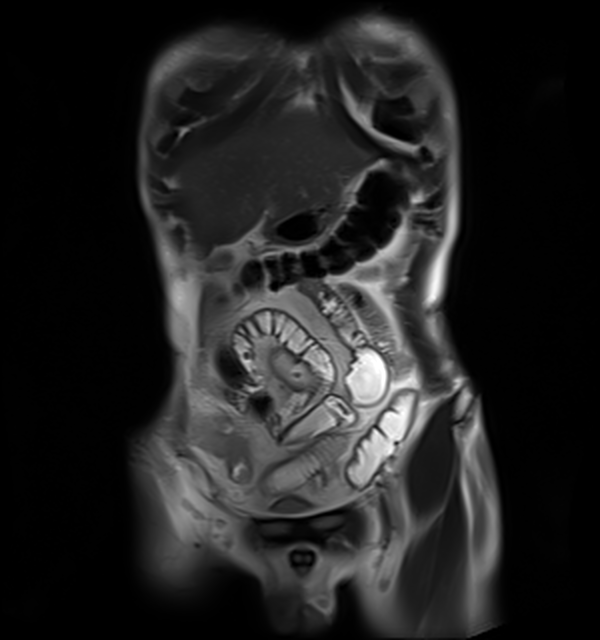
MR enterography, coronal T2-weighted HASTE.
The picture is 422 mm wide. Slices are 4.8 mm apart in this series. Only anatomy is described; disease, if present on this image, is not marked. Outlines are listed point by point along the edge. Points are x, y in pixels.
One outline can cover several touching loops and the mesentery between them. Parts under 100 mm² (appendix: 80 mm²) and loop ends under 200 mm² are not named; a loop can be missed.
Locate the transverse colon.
Outline 386,166 399,166 401,173 415,184 415,189 409,196 409,205 401,212 401,225 391,243 373,259 356,263 347,273 306,277 277,291 268,289 267,273 261,287 238,289 242,287 240,272 246,262 284,252 297,254 319,248 356,201 356,190 366,172.
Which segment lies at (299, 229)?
Stomach.
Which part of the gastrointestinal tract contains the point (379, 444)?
Sigmoid colon.
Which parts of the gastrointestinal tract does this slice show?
This slice shows the stomach, the small intestine (jejunum and ileum) on both sides of the midline, the transverse colon on both sides of the midline and the sigmoid colon to the left of the midline.